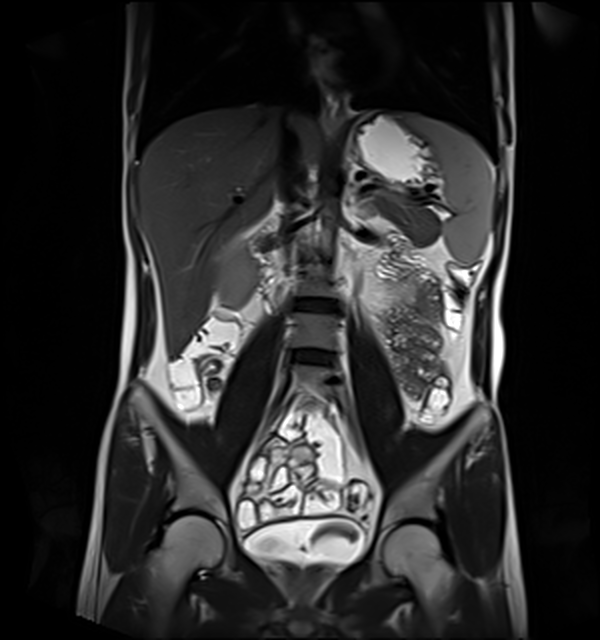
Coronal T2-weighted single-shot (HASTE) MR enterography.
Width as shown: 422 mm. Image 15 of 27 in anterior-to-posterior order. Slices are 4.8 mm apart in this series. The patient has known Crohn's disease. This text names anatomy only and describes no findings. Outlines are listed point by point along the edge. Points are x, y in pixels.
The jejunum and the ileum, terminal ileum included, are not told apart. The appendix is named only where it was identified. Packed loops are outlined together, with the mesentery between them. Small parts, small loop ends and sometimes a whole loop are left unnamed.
This slice shows the stomach on the left side, the duodenum on the right side, the small intestine on both sides, the cecum on the right side, the ascending colon on the right side, the transverse colon on the left side, the descending colon on the left side and the sigmoid colon on the left side.
The stomach lies at outline 378,112 397,118 406,128 429,142 437,164 437,175 441,178 437,187 408,189 390,185 358,163 352,141 354,130 360,122.
Duodenum: outline 274,214 277,214 275,231 268,231 253,242 260,250 267,252 277,266 275,283 264,297 256,291 260,281 260,268 248,253 248,240.
Small intestine, 3 separate parts: outline 212,358 217,358 221,362 221,371 215,375 200,373 198,368; outline 298,388 307,390 312,398 319,398 325,404 325,411 345,444 347,475 341,482 341,505 327,515 278,515 242,529 236,521 236,504 242,497 248,462 274,431, not counting the area inside outline 276,448 285,448 287,453 283,456 283,461 271,472 267,484 267,495 256,501 252,496 257,496 262,491 264,480 268,475 268,468 272,463 270,458; outline 390,232 405,234 415,249 425,256 427,267 441,280 441,365 419,401 412,401 398,383 392,367 392,352 384,343 376,319 382,308 402,300 409,302 414,295 413,285 386,283 374,275 376,262 388,249 386,236.
The cecum is seen at outline 170,358 183,358 194,364 201,364 197,371 201,374 199,383 203,386 205,399 193,411 178,409 172,397 166,367.
Ascending colon: outline 218,306 237,312 241,318 243,331 235,349 214,355 201,363 176,357 190,343 194,332 206,316.
The transverse colon is seen at outline 444,280 457,292 463,310 463,323 457,341 448,335 448,328 442,323 440,290.
The descending colon lies in 2 separate regions: outline 442,364 451,378 451,403 424,401 426,392; outline 446,260 455,260 466,268 476,260 481,262 463,309 458,292 448,281 444,267.
The sigmoid colon appears in 2 parts: outline 352,478 367,482 371,490 371,499 355,513 340,507 342,486; outline 424,402 449,404 449,407 433,423 422,423 418,412.